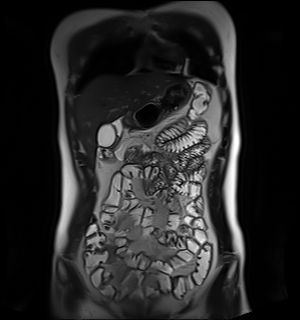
Bowel MRI (enterography), T2-weighted, coronal plane.
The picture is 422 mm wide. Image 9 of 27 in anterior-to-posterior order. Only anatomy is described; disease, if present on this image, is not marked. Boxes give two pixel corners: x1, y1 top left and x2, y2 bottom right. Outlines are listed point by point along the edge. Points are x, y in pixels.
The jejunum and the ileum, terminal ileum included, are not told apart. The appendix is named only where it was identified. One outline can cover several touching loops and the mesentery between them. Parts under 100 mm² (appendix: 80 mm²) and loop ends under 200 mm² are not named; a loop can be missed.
Seen on this image: the stomach on both sides of the midline, the jejunum/ileum on both sides of the midline, the cecum on the patient's right, the ascending colon on the patient's right, the transverse colon on both sides of the midline and the sigmoid colon on the patient's left.
The stomach occupies outline 178,80 186,81 191,88 190,97 182,108 146,130 137,130 123,125 122,119 124,117 130,115 133,111 148,101 160,98 165,93 167,88.
The jejunum/ileum occupies outline 184,117 188,125 191,125 199,119 204,120 207,124 206,135 211,143 209,149 203,155 206,162 206,173 201,182 201,196 203,199 202,217 207,226 205,231 207,239 200,246 190,261 172,272 170,275 170,291 168,293 162,294 155,301 146,297 140,300 125,298 120,301 115,301 100,293 91,284 89,275 85,271 82,257 85,250 91,253 97,253 100,251 107,250 105,246 106,243 110,247 113,247 115,244 113,242 115,235 104,228 99,217 101,202 108,194 112,175 125,163 124,159 129,147 137,146 143,153 157,150 154,143 156,135 164,127, excluding the area inside outline 133,179 141,180 144,194 155,199 158,199 167,209 168,213 166,217 165,228 163,230 152,224 154,210 150,206 143,205 136,196 133,191, outline 177,195 188,197 190,199 190,200 187,202 184,206 184,209 186,213 183,216 182,216 182,208 177,197, outline 119,211 126,213 130,217 132,224 135,227 139,226 141,228 143,235 153,236 159,244 174,250 174,254 163,260 151,259 142,251 134,253 128,248 129,240 126,236 126,233 129,231 129,229 118,229 119,221 116,213, outline 117,258 122,260 127,268 120,280 120,289 118,290 110,282 113,278 112,273 106,270 103,266 103,264 110,264 114,262 and outline 147,273 154,274 155,285 144,283.
The cecum occupies box x1=84 y1=215 x2=106 y2=252.
The ascending colon is seen at outline 99,146 109,146 116,160 110,161 100,159 96,155 96,150.
The transverse colon lies in 3 separate regions: outline 119,142 128,146 128,149 125,153 123,160 117,160 110,146 115,145; box x1=140 y1=144 x2=150 y2=151; outline 197,81 202,82 211,88 211,99 207,109 199,118 188,124 185,115 190,107 190,103 193,98 193,86.
The sigmoid colon is seen at outline 207,242 212,245 212,262 206,278 202,284 188,290 182,299 175,298 171,291 172,278 177,275 187,275 195,268 197,254 203,244.